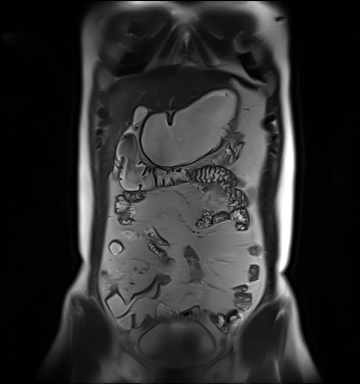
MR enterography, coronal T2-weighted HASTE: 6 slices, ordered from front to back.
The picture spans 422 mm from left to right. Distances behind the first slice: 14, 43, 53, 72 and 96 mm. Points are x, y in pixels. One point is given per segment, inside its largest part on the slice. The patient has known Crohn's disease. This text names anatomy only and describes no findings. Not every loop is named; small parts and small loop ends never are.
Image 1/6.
Stomach (190, 133), small bowel (110, 301), ascending colon (117, 161), transverse colon (135, 175).
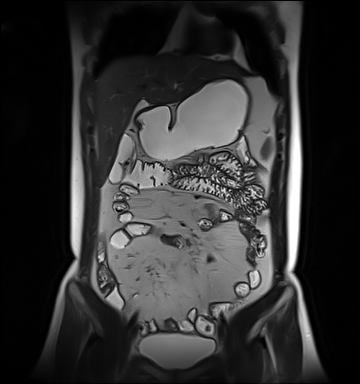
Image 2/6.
Stomach (215, 116), small bowel (255, 273), cecum (104, 283), ascending colon (103, 266), transverse colon (143, 175), descending colon (246, 158).
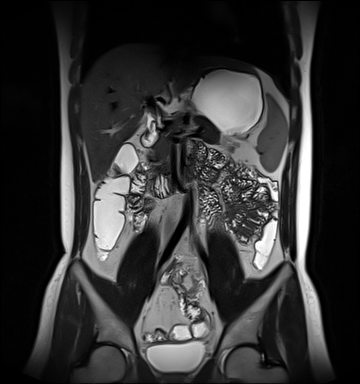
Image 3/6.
Stomach (233, 101), duodenum (196, 161), small bowel (261, 189), ascending colon (109, 203), descending colon (263, 246), sigmoid colon (201, 329).
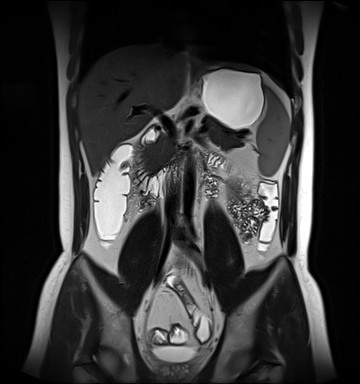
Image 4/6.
Stomach (236, 98), duodenum (156, 184), small bowel (252, 222), ascending colon (114, 184), descending colon (268, 191), sigmoid colon (203, 331).
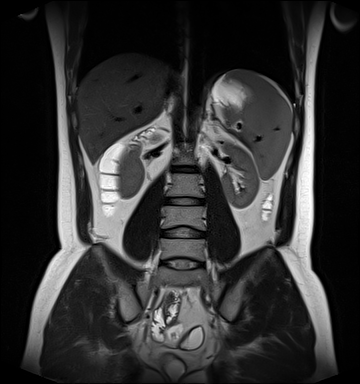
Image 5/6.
Stomach (226, 91), duodenum (150, 134), small bowel (158, 317), ascending colon (108, 166), descending colon (267, 204), sigmoid colon (197, 332), rectum (173, 366).
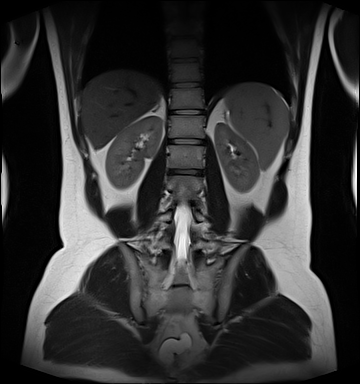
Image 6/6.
Rectum (172, 347).
In order along the tract: stomach on images 1, 2, 3, 4 and 5; duodenum on images 3, 4 and 5; small bowel on images 1, 2, 3, 4 and 5; cecum on image 2; ascending colon on images 1, 2, 3, 4 and 5; transverse colon on images 1 and 2; descending colon on images 2, 3, 4 and 5; sigmoid colon on images 3, 4 and 5; rectum on images 5 and 6.